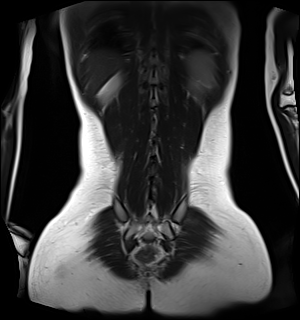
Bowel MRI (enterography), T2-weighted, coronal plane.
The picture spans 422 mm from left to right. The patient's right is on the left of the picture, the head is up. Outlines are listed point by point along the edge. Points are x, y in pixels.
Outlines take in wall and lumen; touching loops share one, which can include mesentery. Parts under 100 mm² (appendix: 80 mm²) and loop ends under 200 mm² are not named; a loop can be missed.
{"rectum": "outline 146,246 152,246 156,248 159,254 152,261 142,262 139,259 136,258 134,255"}